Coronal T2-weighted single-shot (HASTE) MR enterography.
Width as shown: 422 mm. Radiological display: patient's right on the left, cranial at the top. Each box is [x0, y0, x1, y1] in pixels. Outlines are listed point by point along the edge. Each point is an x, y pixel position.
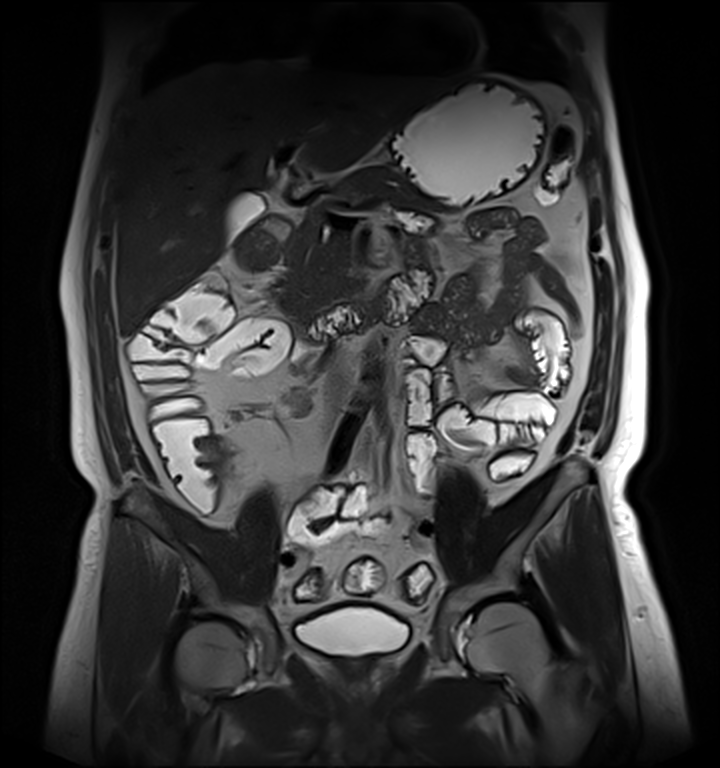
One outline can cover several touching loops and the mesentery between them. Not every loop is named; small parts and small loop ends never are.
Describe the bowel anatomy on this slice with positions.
Seen on this image: the stomach on both sides of the midline, the duodenum on both sides of the midline, the small intestine (jejunum and ileum) on both sides of the midline, the cecum to the right of the midline, the ascending colon to the right of the midline, the transverse colon on both sides of the midline and the sigmoid colon on both sides of the midline.
The stomach lies in 2 separate regions: box [234, 224, 281, 271]; box [386, 78, 547, 209].
The duodenum lies in 2 separate regions: outline 262,214 285,216 293,222 295,237 287,247 280,245 271,229 254,221; outline 402,234 421,236 425,242 425,251 437,274 433,297 413,312 405,327 386,327 378,321 357,337 344,335 327,343 304,343 294,333 296,318 309,320 338,302 371,298 382,278 406,269.
The small intestine (jejunum and ileum) appears in 5 parts: outline 246,316 283,320 293,328 296,340 321,344 323,351 306,351 303,361 291,367 286,365 261,381 242,381 225,369 206,371 190,365 194,344 219,336; outline 214,434 223,438 229,450 231,473 227,479 218,479 215,471 200,469 196,465 198,456 192,440 196,436; box [284, 478, 395, 549]; box [392, 208, 445, 239]; outline 488,206 513,206 541,222 547,236 541,251 559,268 573,292 583,335 574,337 569,332 573,352 571,383 561,399 553,400 557,423 547,437 527,447 496,447 468,455 448,447 434,427 433,433 439,440 439,453 433,462 437,493 424,501 414,493 414,478 404,453 408,432 404,425 404,372 398,363 400,344 414,312 424,302 432,301 446,276 465,272 476,258 481,258 477,293 483,305 496,297 500,287 500,244 511,240 514,230 500,229 493,237 476,243 464,227 468,214, not counting the area inside outline 530,274 537,278 539,289 552,300 555,300 571,318 569,320 569,331 551,307 547,305 526,305 530,301 530,294 526,291 526,288 530,285 528,281 and outline 508,326 516,336 527,338 527,351 535,358 531,367 525,363 506,363 503,368 505,377 523,389 514,389 510,385 490,389 469,399 464,397 454,379 454,364 450,361 452,350 457,348 457,355 464,362 473,362 478,357 480,346 495,346 504,339.
The cecum lies at outline 174,440 193,442 195,465 200,470 211,470 223,482 223,501 209,517 194,511 162,469 154,446 165,446.
The ascending colon is seen at outline 140,326 158,348 168,344 193,346 189,358 193,383 183,393 195,392 205,400 203,415 213,422 211,435 196,435 191,441 174,439 163,445 154,445 148,439 146,398 136,387 124,355 124,344.
The transverse colon lies in 2 separate regions: outline 208,268 217,268 229,278 237,304 235,321 219,335 193,345 168,343 158,347 140,324 166,300 189,290; outline 560,122 577,130 579,145 571,162 571,181 567,191 555,203 542,207 532,197 530,188 544,167 550,136.
The sigmoid colon lies in 4 separate regions: box [292, 564, 333, 605]; box [340, 552, 387, 597]; box [394, 560, 437, 607]; box [484, 448, 539, 483].